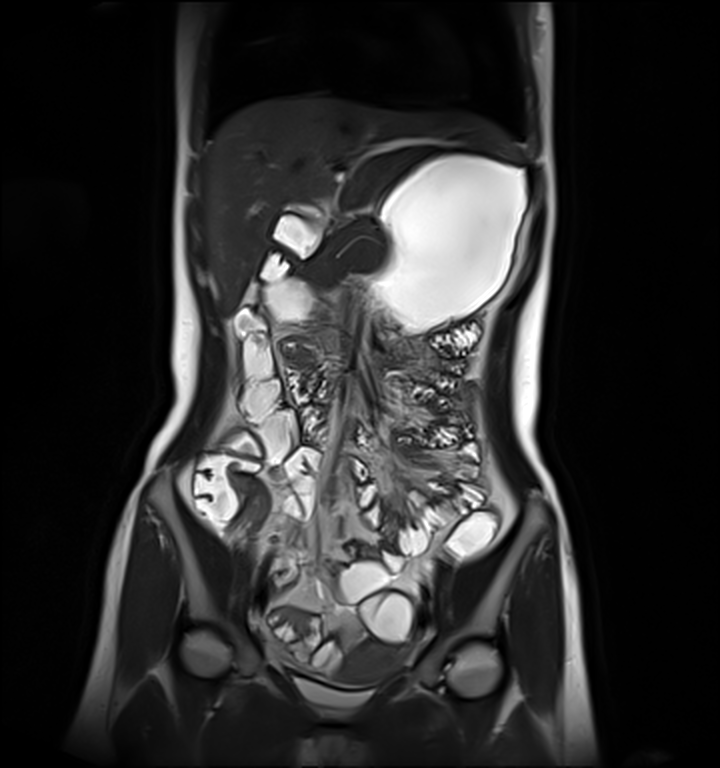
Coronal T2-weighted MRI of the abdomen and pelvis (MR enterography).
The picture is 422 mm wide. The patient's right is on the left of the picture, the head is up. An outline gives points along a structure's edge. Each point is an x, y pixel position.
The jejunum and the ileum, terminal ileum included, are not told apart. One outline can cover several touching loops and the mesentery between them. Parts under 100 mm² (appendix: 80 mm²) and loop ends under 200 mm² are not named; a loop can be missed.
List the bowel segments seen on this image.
The slice passes through the stomach on both sides, the duodenum, the small bowel on both sides, the cecum on the right side, the ascending colon on the right side, the transverse colon on both sides and the sigmoid colon.
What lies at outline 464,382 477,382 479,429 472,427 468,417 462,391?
Transverse colon.
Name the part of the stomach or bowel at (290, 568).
Small bowel.
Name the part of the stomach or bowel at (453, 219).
Stomach.
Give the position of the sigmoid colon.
Outline 412,572 423,572 425,581 417,582 417,595 411,598 417,604 417,623 411,639 403,645 382,645 370,637 358,621 356,602 384,588 397,588 409,594; outline 482,506 495,506 499,510 501,529 495,539 459,563 436,557 431,567 424,569 422,562 428,557 428,552 444,541 448,530 466,512.